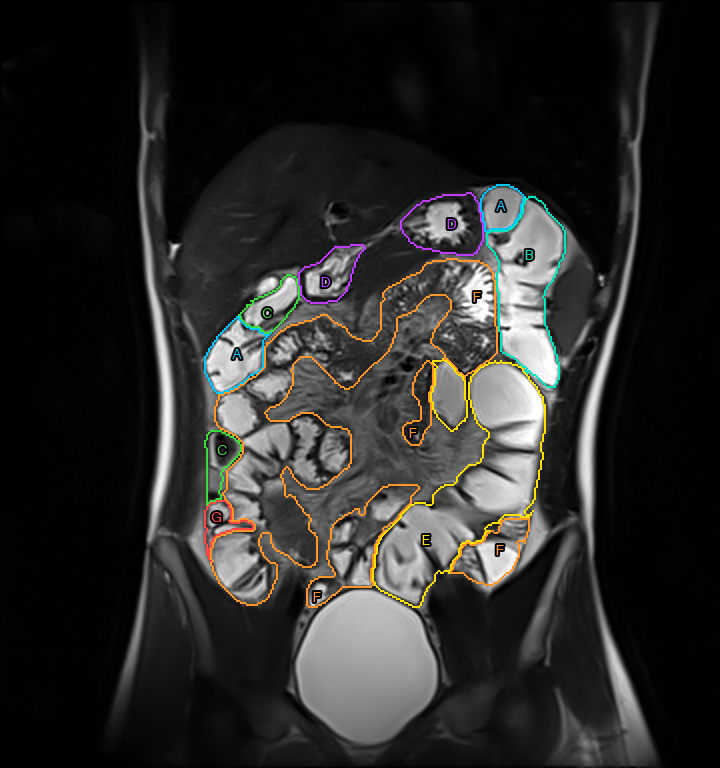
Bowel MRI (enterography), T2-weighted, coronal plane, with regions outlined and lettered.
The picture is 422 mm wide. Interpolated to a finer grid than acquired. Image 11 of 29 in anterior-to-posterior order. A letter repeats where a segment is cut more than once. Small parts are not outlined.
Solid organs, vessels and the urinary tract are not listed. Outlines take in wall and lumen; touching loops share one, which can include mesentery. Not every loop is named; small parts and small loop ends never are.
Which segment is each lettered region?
A: transverse colon
B: descending colon
C: ascending colon
D: stomach
E: sigmoid colon
F: small intestine (jejunum and ileum)
G: cecum